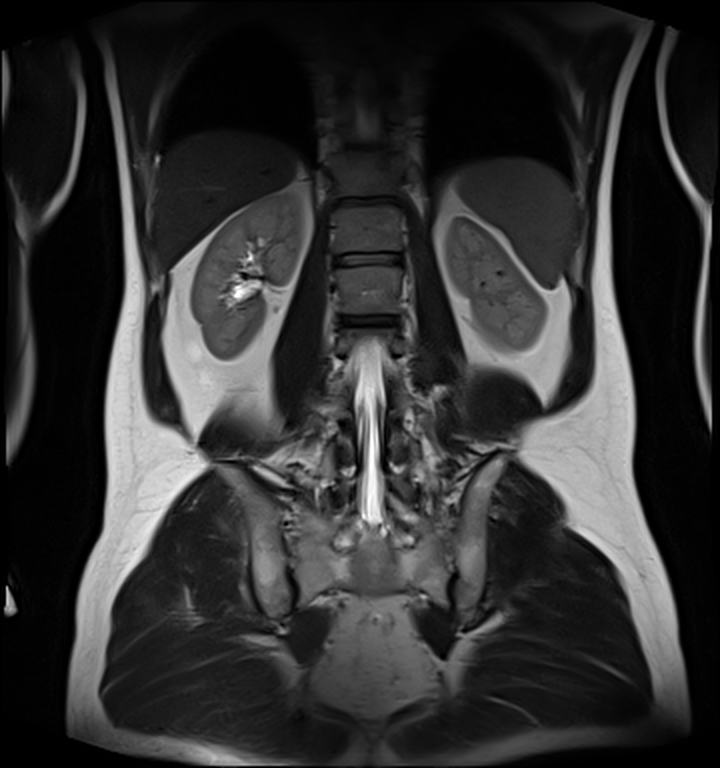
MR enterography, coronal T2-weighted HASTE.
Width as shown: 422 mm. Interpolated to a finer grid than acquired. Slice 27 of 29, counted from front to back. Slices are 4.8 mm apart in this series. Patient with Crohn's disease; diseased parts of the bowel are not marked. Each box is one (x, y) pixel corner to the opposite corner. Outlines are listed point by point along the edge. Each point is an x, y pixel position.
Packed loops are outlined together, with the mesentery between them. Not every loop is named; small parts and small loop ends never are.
This image shows no part of the stomach, small intestine, colon or rectum.